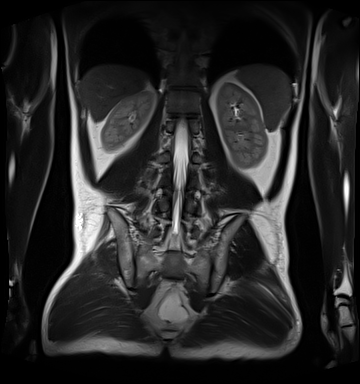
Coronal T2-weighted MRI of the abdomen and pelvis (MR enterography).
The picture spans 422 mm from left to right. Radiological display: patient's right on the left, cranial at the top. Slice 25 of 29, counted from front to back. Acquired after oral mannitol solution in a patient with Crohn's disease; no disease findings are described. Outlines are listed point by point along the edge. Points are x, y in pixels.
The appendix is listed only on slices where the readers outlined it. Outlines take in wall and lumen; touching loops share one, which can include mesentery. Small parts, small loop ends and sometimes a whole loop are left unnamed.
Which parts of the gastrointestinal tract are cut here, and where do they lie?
This slice shows the rectum.
Rectum: outline 170,289 178,291 182,302 189,313 188,319 178,325 169,324 161,320 157,315 158,304 164,294.